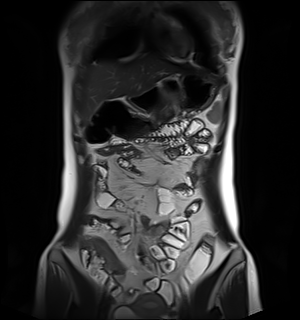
Coronal T2-weighted single-shot (HASTE) MR enterography.
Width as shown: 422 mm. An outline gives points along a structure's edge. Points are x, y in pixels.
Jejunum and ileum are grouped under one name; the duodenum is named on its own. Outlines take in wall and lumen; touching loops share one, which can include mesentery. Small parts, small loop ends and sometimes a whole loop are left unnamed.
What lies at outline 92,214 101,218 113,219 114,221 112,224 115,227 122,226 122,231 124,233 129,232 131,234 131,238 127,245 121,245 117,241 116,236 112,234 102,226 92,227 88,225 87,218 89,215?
Small intestine (jejunum and ileum).
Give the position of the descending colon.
Outline 203,233 210,233 214,238 215,248 211,255 202,250 199,246 199,239.
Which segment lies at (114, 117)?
Transverse colon.
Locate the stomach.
Outline 154,87 157,87 162,91 165,101 163,104 163,108 156,112 142,112 136,107 130,104 126,98 127,95 135,96 143,91; outline 186,72 221,73 227,80 227,83 220,85 216,95 205,109 199,113 181,118 178,113 181,102 184,98 184,92 179,85 179,79 181,74.
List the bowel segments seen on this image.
The slice passes through the stomach, the small intestine (jejunum and ileum) on both sides, the cecum on the right side, the transverse colon on both sides, the descending colon on the left side and the sigmoid colon.